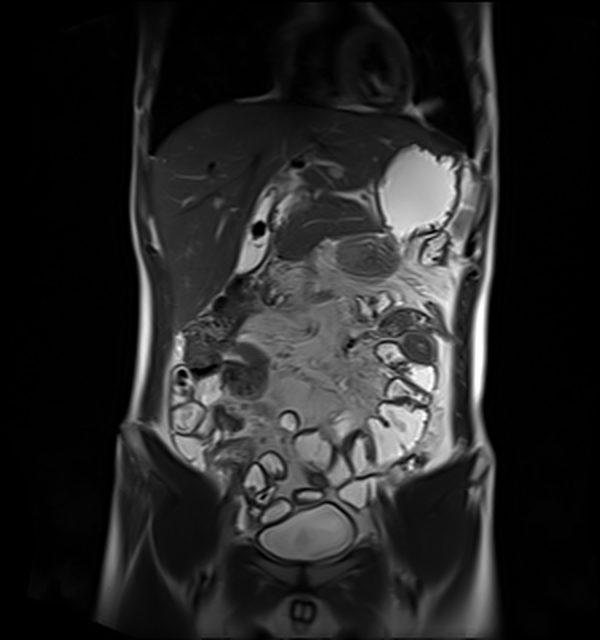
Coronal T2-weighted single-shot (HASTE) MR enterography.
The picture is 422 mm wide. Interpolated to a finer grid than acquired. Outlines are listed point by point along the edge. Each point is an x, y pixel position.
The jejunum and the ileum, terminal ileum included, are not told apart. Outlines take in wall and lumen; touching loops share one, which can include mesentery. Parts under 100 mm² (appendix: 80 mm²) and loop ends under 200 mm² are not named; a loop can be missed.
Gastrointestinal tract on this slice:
- Stomach: outline (408, 142) (419, 142) (436, 152) (455, 152) (463, 160) (465, 169) (453, 217) (443, 229) (410, 239) (400, 257) (398, 246) (388, 237) (378, 213) (374, 186) (394, 150)
- Duodenum: outline (296, 186) (309, 186) (313, 199) (292, 213) (281, 229) (272, 231) (266, 223) (272, 204)
- Jejunum/ileum: outline (238, 274) (247, 275) (239, 282) (237, 295) (248, 302) (257, 298) (261, 313) (250, 313) (243, 320) (235, 339) (238, 344) (242, 340) (253, 344) (267, 356) (267, 373) (259, 397) (250, 399) (234, 395) (226, 387) (217, 403) (243, 420) (243, 427) (233, 437) (247, 438) (254, 458) (266, 450) (273, 450) (285, 460) (287, 477) (277, 482) (277, 495) (284, 498) (289, 498) (296, 488) (305, 488) (308, 480) (304, 464) (294, 451) (292, 434) (278, 425) (280, 412) (297, 412) (300, 430) (321, 428) (331, 436) (330, 416) (341, 414) (347, 408) (353, 423) (363, 430) (366, 416) (376, 413) (382, 389) (382, 364) (374, 355) (374, 346) (382, 339) (376, 333) (378, 322) (396, 308) (423, 308) (443, 338) (435, 362) (437, 385) (429, 404) (431, 417) (409, 451) (381, 467) (374, 467) (367, 475) (354, 477) (339, 487) (328, 487) (325, 497) (313, 507) (296, 507) (289, 517) (271, 525) (248, 521) (241, 533) (232, 527) (232, 518) (240, 507) (234, 496) (242, 493) (238, 478) (220, 475) (213, 465) (205, 471) (192, 467) (174, 447) (168, 427) (168, 394) (170, 372) (176, 365) (176, 336) (184, 333) (186, 322) (209, 310) (226, 284); outline (348, 236) (391, 238) (399, 256) (397, 269) (387, 277) (368, 277) (346, 269) (336, 259) (336, 248)
- Ascending colon: outline (246, 276) (253, 276) (257, 280) (257, 297) (253, 301) (242, 299) (238, 295) (238, 286)
- Transverse colon: outline (380, 288) (385, 288) (388, 292) (390, 288) (395, 288) (398, 292) (401, 290) (403, 303) (390, 305) (375, 319) (360, 323) (356, 319) (354, 296) (361, 294) (369, 304) (374, 292); outline (428, 302) (431, 302) (434, 306) (436, 304) (441, 306) (441, 311) (439, 313) (443, 316) (447, 327) (451, 330) (451, 335) (449, 337) (446, 337) (440, 331) (436, 320) (432, 317) (432, 314) (426, 307)
- Descending colon: outline (436, 230) (443, 230) (449, 236) (447, 259) (441, 267) (432, 265) (429, 269) (422, 269) (416, 259) (416, 250) (420, 242) (429, 238)
- Sigmoid colon: outline (414, 448) (416, 454) (427, 454) (427, 463) (413, 473) (408, 473) (401, 481) (378, 485) (377, 495) (367, 507) (354, 511) (336, 497) (334, 488) (372, 472) (381, 474)